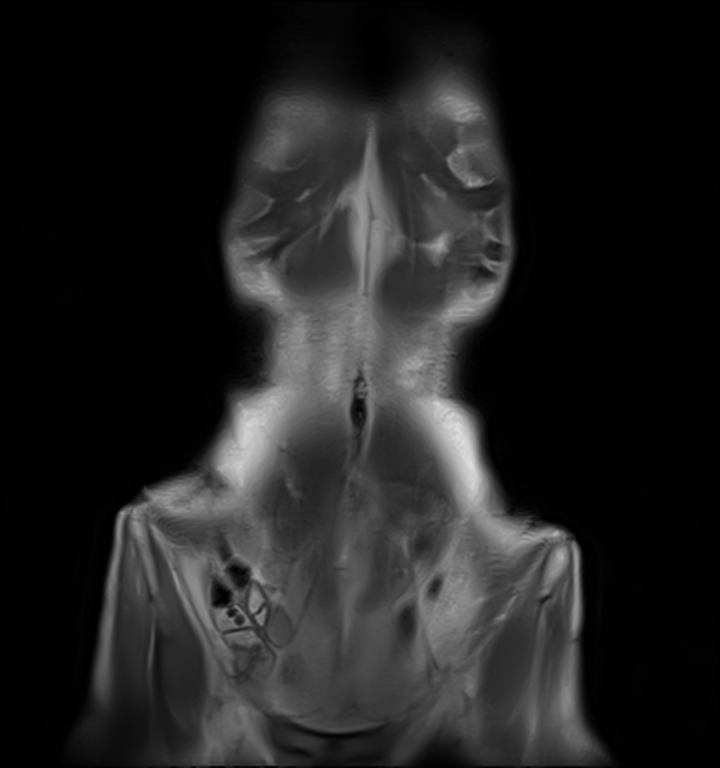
Coronal T2-weighted MRI of the abdomen and pelvis (MR enterography).
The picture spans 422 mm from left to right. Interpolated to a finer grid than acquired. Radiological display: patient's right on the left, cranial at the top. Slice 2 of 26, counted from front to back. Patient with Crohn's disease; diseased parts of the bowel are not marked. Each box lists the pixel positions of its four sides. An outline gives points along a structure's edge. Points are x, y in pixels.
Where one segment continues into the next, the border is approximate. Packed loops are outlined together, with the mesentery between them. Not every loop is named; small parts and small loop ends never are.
{"small bowel": "box left=398, top=608, right=415, bottom=649", "cecum": "outline (252, 580) (263, 586) (269, 599) (289, 616) (293, 637) (277, 652) (269, 667) (258, 669) (247, 683) (240, 683) (234, 673) (234, 656) (214, 631) (214, 624) (226, 617) (238, 590)", "ascending colon": "outline (220, 538) (227, 540) (238, 564) (249, 566) (251, 579) (237, 590) (225, 617) (216, 619) (204, 603) (204, 588) (208, 558) (214, 553) (214, 544)", "sigmoid colon": "box left=414, top=524, right=443, bottom=565"}